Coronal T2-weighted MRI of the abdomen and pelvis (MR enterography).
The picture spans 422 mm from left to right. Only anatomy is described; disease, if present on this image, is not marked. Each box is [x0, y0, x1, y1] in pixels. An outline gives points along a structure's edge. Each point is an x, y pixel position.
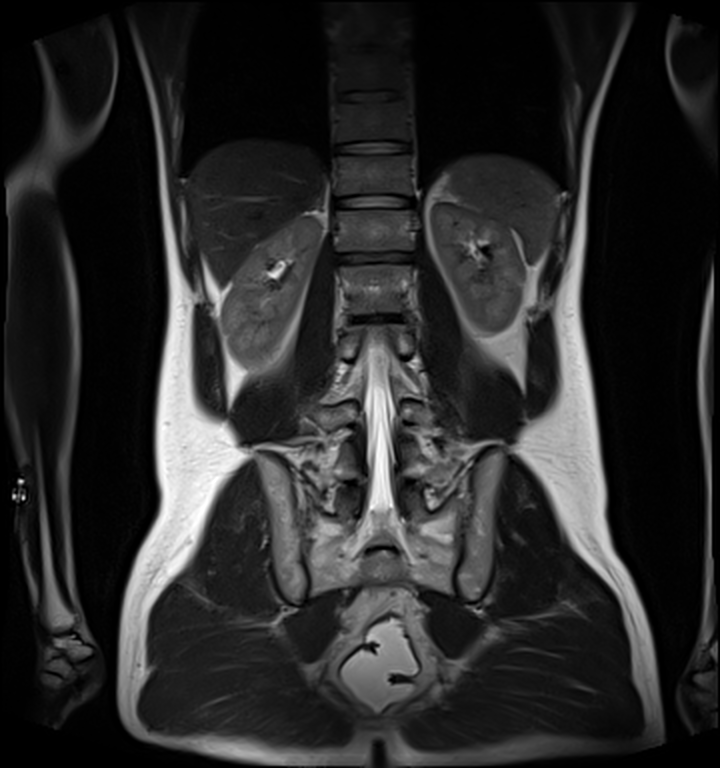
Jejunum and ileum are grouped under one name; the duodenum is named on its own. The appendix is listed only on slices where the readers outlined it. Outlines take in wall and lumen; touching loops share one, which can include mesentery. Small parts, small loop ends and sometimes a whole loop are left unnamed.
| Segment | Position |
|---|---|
| rectum | box [336, 612, 421, 713] |